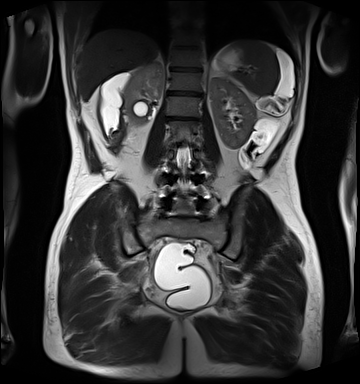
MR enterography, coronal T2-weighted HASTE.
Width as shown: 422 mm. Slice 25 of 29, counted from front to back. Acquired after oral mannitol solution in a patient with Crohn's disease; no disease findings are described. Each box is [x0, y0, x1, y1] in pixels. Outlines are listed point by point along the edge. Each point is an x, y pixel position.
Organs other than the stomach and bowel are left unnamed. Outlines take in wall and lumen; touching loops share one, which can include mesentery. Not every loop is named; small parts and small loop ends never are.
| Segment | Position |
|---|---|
| stomach | box [211, 44, 241, 71] |
| ascending colon | box [96, 72, 130, 154] |
| descending colon | outline 278,47 287,52 293,59 296,89 289,101 287,111 279,118 280,126 271,144 255,159 251,167 242,169 237,159 238,150 247,144 254,123 265,114 257,109 255,101 259,97 272,95 280,85 281,75 275,53 |
| sigmoid colon | outline 170,241 190,242 196,247 196,251 193,255 179,250 162,250 158,253 160,248 |
| rectum | box [152, 251, 212, 311] |